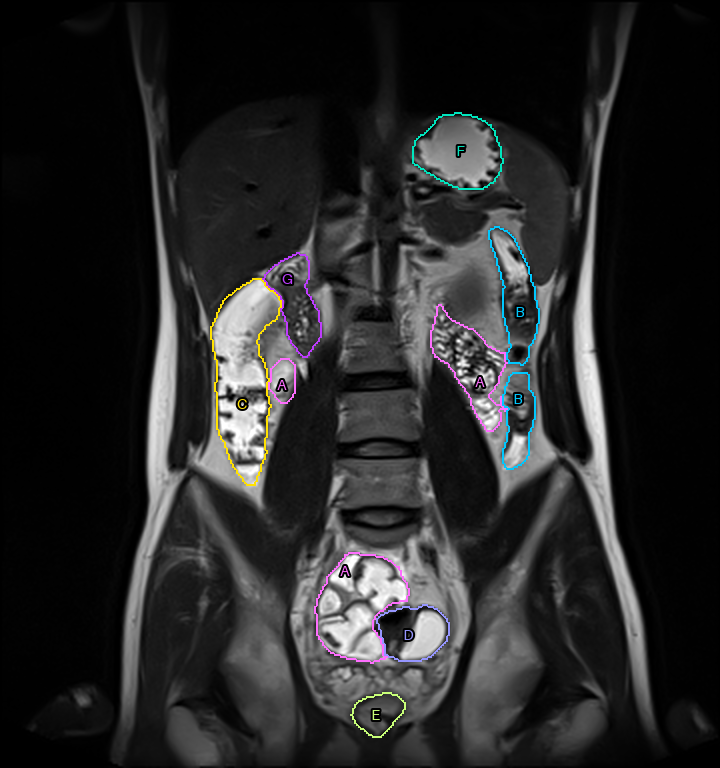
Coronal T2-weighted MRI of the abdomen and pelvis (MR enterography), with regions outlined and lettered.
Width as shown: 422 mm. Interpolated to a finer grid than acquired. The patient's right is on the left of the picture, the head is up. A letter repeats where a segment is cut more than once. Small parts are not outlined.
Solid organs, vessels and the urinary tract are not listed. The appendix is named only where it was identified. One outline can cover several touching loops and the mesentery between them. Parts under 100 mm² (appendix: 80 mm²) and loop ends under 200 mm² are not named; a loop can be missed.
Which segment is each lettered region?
A: small intestine (jejunum and ileum)
B: descending colon
C: ascending colon
D: sigmoid colon
E: rectum
F: stomach
G: duodenum